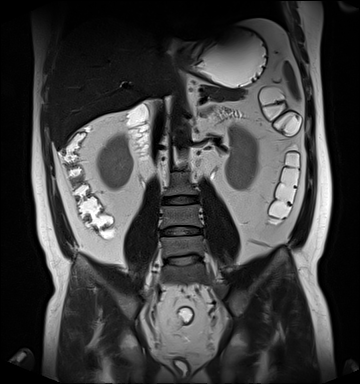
Bowel MRI (enterography), T2-weighted, coronal plane.
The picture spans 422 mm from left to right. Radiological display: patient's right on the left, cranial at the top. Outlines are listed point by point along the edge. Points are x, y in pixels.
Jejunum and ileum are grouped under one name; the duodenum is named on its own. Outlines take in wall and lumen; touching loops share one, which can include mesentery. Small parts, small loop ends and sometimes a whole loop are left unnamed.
This slice shows the stomach, the duodenum on the right side, the small intestine (jejunum and ileum) on the left side, the cecum on the right side, the ascending colon on the right side, the descending colon on the left side, the sigmoid colon and the rectum.
Stomach: outline (236, 26) (248, 27) (257, 32) (263, 38) (268, 48) (268, 61) (259, 78) (250, 85) (231, 89) (208, 82) (193, 74) (191, 66) (196, 61) (203, 46) (222, 32).
Duodenum: outline (141, 102) (148, 106) (150, 113) (148, 120) (148, 157) (144, 162) (139, 160) (124, 121) (126, 113).
The small intestine (jejunum and ileum) lies at outline (223, 107) (237, 110) (241, 113) (241, 116) (238, 118) (226, 118) (221, 120) (217, 115) (217, 112).
The cecum is seen at outline (112, 228) (114, 228) (115, 234) (110, 239) (104, 239) (95, 231) (100, 232) (102, 230).
The ascending colon occupies outline (86, 126) (89, 126) (90, 130) (78, 151) (79, 162) (92, 191) (100, 200) (105, 210) (114, 218) (114, 227) (100, 231) (86, 227) (78, 216) (75, 200) (71, 194) (69, 178) (57, 154) (78, 130).
The descending colon appears in 2 parts: outline (271, 85) (277, 86) (283, 91) (288, 107) (295, 110) (302, 117) (300, 129) (293, 137) (286, 137) (274, 130) (260, 110) (258, 91) (263, 86); outline (291, 144) (296, 144) (300, 153) (301, 167) (298, 188) (291, 212) (280, 224) (274, 226) (267, 223) (268, 216) (266, 210) (272, 199) (272, 194) (283, 165) (284, 154).
Sigmoid colon: outline (181, 306) (189, 306) (193, 309) (194, 316) (190, 324) (180, 324) (176, 315) (176, 310).
The rectum occupies outline (176, 356) (182, 356) (190, 365) (190, 372) (185, 378) (181, 378) (179, 376) (171, 362) (172, 359).